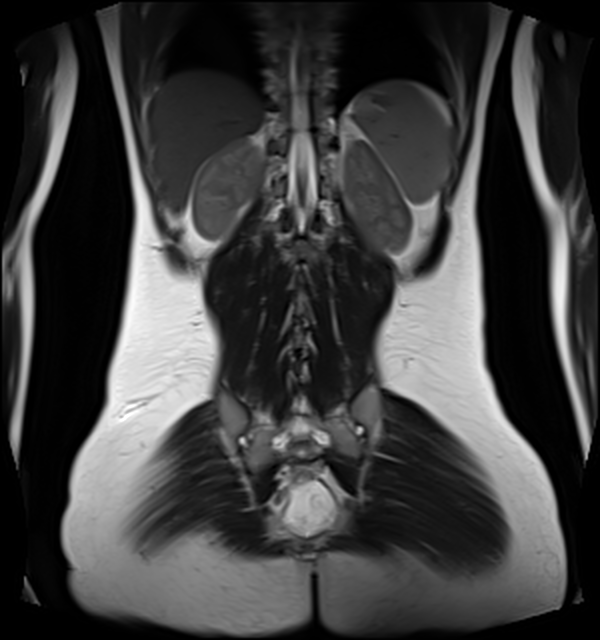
Magnetic resonance enterography at 3 T, coronal T2 HASTE.
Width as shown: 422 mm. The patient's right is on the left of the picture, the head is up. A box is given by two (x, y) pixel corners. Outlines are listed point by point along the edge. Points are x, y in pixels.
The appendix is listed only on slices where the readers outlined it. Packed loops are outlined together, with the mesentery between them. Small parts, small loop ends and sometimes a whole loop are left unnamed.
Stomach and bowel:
- Rectum: box (282, 470)-(337, 539)